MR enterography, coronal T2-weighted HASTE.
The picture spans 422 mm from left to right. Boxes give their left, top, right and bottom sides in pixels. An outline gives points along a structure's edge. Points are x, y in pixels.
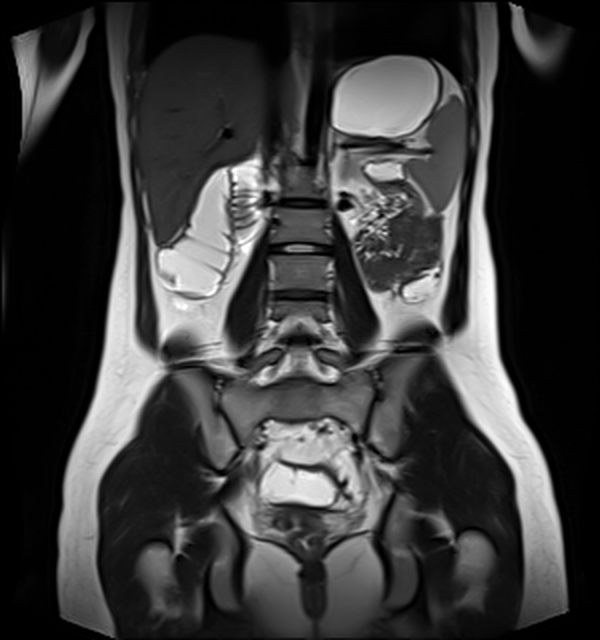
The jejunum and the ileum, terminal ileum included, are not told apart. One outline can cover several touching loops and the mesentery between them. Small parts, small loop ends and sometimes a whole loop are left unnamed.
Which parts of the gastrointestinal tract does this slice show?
This slice shows the stomach, the duodenum on the patient's right, the small bowel on the patient's left, the ascending colon on the patient's right, the descending colon on the patient's left, the sigmoid colon on both sides of the midline and the rectum.
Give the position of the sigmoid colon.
Box left=256, top=450, right=361, bottom=509.
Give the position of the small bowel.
Outline (370, 184) (382, 192) (401, 190) (413, 202) (420, 216) (431, 216) (439, 224) (439, 247) (435, 257) (404, 279) (395, 288) (395, 293) (376, 293) (368, 287) (354, 247) (354, 236) (358, 231) (354, 219) (358, 202) (364, 188).
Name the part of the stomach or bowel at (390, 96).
Stomach.
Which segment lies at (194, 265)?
Ascending colon.
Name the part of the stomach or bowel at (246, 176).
Duodenum.
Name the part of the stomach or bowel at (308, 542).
Rectum.